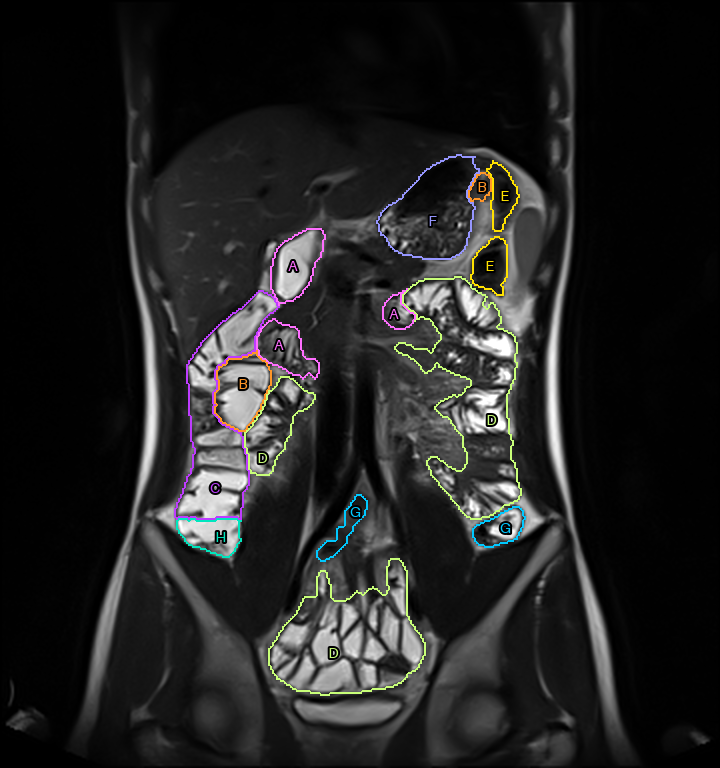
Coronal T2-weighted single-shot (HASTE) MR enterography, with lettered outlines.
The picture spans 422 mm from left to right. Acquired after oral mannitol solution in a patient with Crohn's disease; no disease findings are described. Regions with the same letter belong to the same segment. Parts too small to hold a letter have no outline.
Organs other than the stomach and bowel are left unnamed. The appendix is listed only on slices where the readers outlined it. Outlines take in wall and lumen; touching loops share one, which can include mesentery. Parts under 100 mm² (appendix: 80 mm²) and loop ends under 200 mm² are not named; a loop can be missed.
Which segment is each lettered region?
A: duodenum
B: transverse colon
C: ascending colon
D: small intestine
E: descending colon
F: stomach
G: sigmoid colon
H: cecum